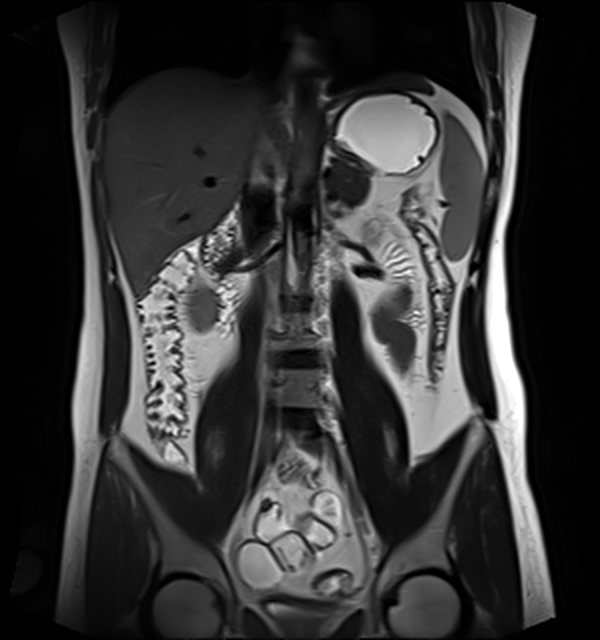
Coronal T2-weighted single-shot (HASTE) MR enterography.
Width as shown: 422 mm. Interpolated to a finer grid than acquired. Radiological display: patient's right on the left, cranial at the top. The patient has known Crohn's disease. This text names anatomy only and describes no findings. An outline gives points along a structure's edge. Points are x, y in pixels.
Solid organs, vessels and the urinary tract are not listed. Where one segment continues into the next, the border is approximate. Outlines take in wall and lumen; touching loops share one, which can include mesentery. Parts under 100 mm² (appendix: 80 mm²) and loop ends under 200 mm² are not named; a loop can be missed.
Seen on this image: the stomach on the patient's left, the duodenum on the patient's right, the jejunum/ileum on both sides of the midline, the cecum on the patient's right, the ascending colon on the patient's right, the descending colon on the patient's left and the sigmoid colon.
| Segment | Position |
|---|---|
| stomach | outline 384,90 399,90 419,98 433,110 439,124 439,137 431,155 417,169 405,175 382,175 332,143 336,114 350,100 |
| duodenum | outline 236,202 239,204 237,237 231,251 219,264 219,271 222,274 237,274 243,297 237,312 235,331 231,337 224,339 220,337 216,325 216,296 210,285 210,278 200,263 202,242 206,237 202,234 215,226 |
| jejunum/ileum | outline 286,458 299,458 308,466 317,468 319,487 331,490 341,498 343,523 337,530 333,545 324,549 307,569 299,573 288,571 281,583 256,589 248,585 238,571 234,554 240,544 254,537 252,524 260,502 264,498 277,500 291,524 298,514 310,509 308,500 316,491 301,481 282,483 278,479 278,466; outline 390,240 397,240 411,254 415,264 415,279 411,282 413,303 423,308 429,320 429,333 422,333 417,338 415,357 403,373 396,369 388,346 376,337 374,331 374,314 378,306 387,304 400,287 400,282 378,261 380,248 |
| cecum | outline 148,428 166,436 177,436 181,432 173,441 183,450 185,463 166,461 152,443 |
| ascending colon | outline 198,234 205,236 201,242 201,259 187,289 175,300 175,317 183,332 181,375 185,378 187,423 177,435 166,435 152,431 146,425 144,396 148,393 148,384 134,302 146,293 164,262 |
| descending colon | outline 408,190 415,190 419,194 419,201 427,214 425,223 435,234 441,257 455,282 455,295 443,354 443,373 433,386 435,389 432,389 426,367 428,334 432,321 426,287 428,276 418,253 418,244 398,215 402,196 |
| sigmoid colon | outline 334,568 347,570 353,578 351,585 337,597 318,597 310,589 312,580 318,574 |